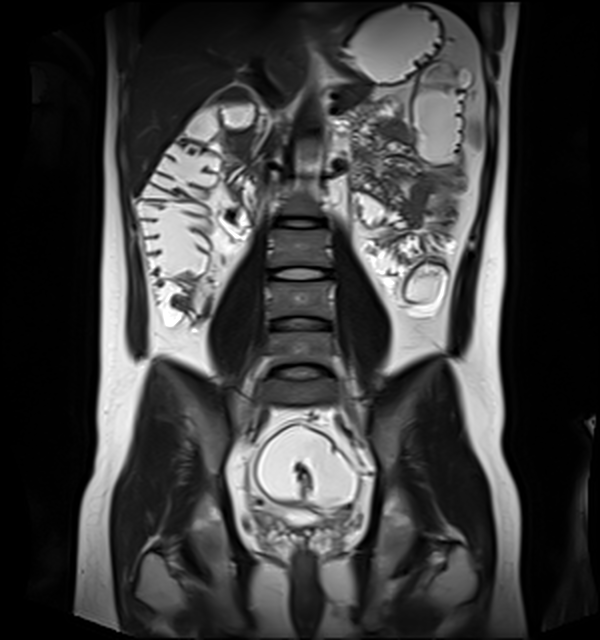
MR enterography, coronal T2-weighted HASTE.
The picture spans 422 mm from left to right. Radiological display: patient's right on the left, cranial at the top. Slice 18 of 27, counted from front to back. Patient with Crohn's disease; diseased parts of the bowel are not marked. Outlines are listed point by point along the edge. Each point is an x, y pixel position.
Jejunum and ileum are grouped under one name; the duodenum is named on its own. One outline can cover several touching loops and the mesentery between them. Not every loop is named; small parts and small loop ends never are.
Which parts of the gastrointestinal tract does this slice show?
The slice passes through the stomach on the left side, the duodenum on both sides, the small intestine (jejunum and ileum) on both sides, the appendix on the right side, the cecum on the right side, the ascending colon on the right side, the transverse colon on both sides, the descending colon on the left side, the sigmoid colon and the rectum.
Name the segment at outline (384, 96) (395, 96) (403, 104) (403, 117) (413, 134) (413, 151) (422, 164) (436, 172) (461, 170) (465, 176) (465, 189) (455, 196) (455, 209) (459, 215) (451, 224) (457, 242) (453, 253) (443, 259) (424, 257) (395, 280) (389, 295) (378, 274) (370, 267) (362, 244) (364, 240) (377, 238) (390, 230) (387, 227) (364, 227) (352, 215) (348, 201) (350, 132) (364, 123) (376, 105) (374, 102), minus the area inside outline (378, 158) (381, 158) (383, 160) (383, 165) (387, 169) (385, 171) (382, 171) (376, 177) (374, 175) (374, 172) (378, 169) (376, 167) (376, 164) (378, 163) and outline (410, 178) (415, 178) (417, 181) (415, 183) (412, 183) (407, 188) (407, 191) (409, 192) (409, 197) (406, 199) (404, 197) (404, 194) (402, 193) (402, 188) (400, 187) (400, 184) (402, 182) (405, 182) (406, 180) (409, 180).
Small intestine (jejunum and ileum).
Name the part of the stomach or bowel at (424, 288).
Descending colon.
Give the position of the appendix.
Outline (208, 296) (213, 298) (211, 307) (209, 308) (209, 315) (201, 322) (197, 331) (192, 333) (190, 331) (192, 322) (188, 319) (187, 315) (182, 313) (182, 308) (186, 304) (191, 304) (193, 306) (193, 313) (197, 318) (202, 313) (204, 302) (208, 299).
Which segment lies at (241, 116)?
Duodenum.
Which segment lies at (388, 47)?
Stomach.